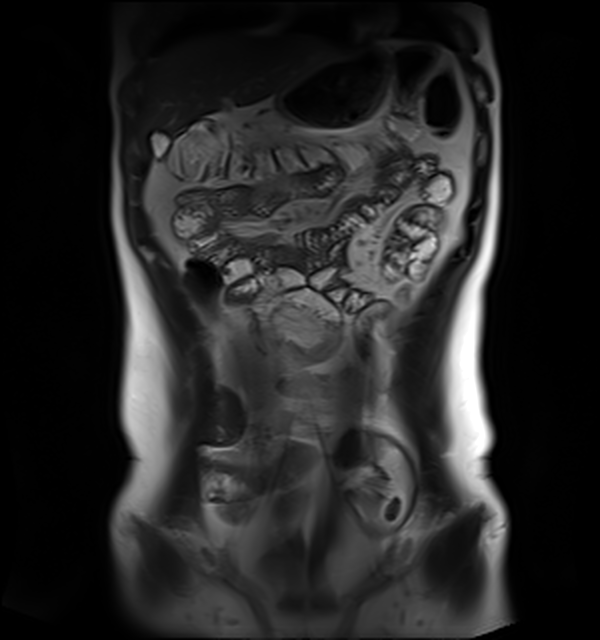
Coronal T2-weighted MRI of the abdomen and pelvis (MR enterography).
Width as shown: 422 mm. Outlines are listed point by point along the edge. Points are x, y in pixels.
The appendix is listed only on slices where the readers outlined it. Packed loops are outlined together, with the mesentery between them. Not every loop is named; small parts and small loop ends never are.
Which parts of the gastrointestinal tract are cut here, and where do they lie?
The slice passes through the stomach, the small intestine on both sides, the transverse colon on both sides, the descending colon on the left side and the sigmoid colon on the left side.
The stomach occupies outline (340, 42) (369, 42) (385, 52) (389, 60) (389, 93) (383, 109) (355, 127) (335, 131) (306, 131) (276, 113) (274, 96) (284, 91) (292, 76).
The small intestine appears in 3 parts: outline (426, 154) (435, 156) (438, 168) (453, 170) (455, 197) (445, 208) (445, 219) (439, 224) (441, 247) (437, 259) (423, 281) (411, 284) (411, 299) (394, 299) (394, 288) (402, 280) (388, 281) (382, 275) (382, 246) (394, 227) (396, 216) (406, 206) (422, 203) (420, 186) (424, 178) (421, 175) (416, 175) (383, 213) (368, 221) (343, 246) (339, 257) (331, 262) (348, 284) (360, 292) (373, 294) (376, 300) (391, 302) (391, 311) (382, 315) (363, 335) (354, 331) (356, 316) (353, 313) (334, 307) (327, 297) (307, 287) (286, 291) (273, 269) (262, 271) (257, 268) (261, 280) (259, 297) (247, 303) (230, 305) (224, 299) (224, 286) (216, 268) (188, 249) (183, 241) (178, 241) (170, 231) (172, 212) (178, 207) (176, 196) (182, 190) (230, 184) (253, 186) (270, 176) (299, 176) (320, 164) (339, 164) (343, 168) (343, 181) (323, 199) (288, 199) (283, 209) (265, 217) (246, 213) (235, 219) (217, 218) (219, 227) (241, 240) (248, 252) (260, 244) (285, 248) (292, 240) (301, 240) (302, 232) (325, 228) (342, 214) (371, 202) (390, 162); outline (208, 462) (234, 476) (253, 482) (253, 493) (219, 501) (200, 499) (198, 478) (204, 464); outline (288, 440) (305, 444) (317, 454) (315, 463) (297, 477) (284, 475) (278, 465) (282, 446).
Transverse colon: outline (420, 44) (437, 44) (441, 59) (433, 64) (417, 92) (421, 118) (419, 137) (404, 139) (399, 153) (382, 155) (377, 163) (363, 171) (346, 175) (339, 163) (320, 163) (305, 173) (287, 177) (270, 175) (249, 181) (212, 177) (190, 181) (176, 177) (168, 167) (168, 150) (176, 136) (202, 118) (219, 120) (229, 136) (229, 145) (250, 156) (272, 146) (293, 146) (298, 140) (313, 142) (327, 150) (328, 142) (334, 140) (383, 136) (390, 131) (384, 125) (384, 114) (392, 109) (396, 91) (394, 50).
Descending colon: outline (448, 62) (453, 64) (455, 83) (461, 92) (463, 113) (453, 135) (445, 141) (436, 141) (430, 137) (424, 125) (422, 90) (432, 76) (443, 70).
The sigmoid colon occupies outline (350, 428) (381, 430) (395, 436) (411, 450) (419, 468) (417, 503) (409, 519) (389, 537) (366, 537) (344, 503) (346, 490) (378, 475) (378, 470) (367, 463) (358, 463) (349, 469) (338, 469) (334, 465) (332, 452) (336, 438).